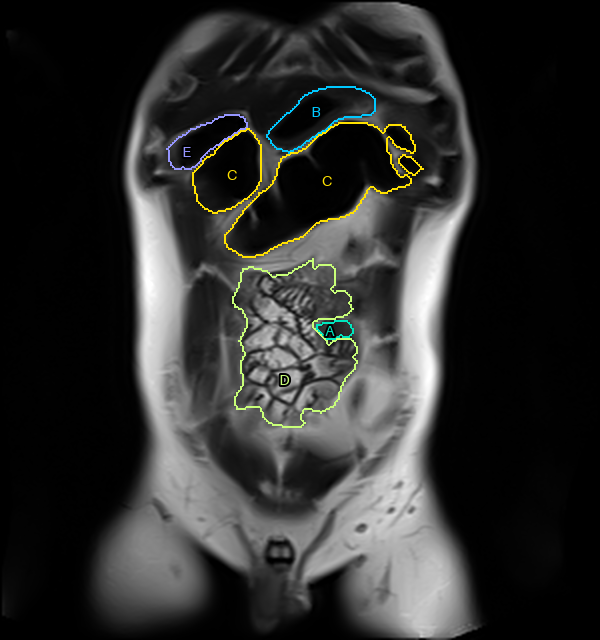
Coronal T2-weighted MRI of the abdomen and pelvis (MR enterography), with regions outlined and lettered.
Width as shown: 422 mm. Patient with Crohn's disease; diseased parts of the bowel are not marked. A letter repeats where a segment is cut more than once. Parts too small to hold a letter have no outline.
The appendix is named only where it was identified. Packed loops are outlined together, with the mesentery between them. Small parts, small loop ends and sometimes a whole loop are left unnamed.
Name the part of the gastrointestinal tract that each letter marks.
A: sigmoid colon
B: stomach
C: transverse colon
D: small intestine
E: ascending colon